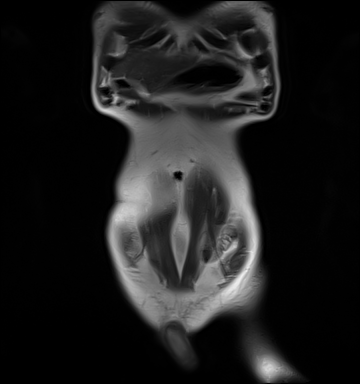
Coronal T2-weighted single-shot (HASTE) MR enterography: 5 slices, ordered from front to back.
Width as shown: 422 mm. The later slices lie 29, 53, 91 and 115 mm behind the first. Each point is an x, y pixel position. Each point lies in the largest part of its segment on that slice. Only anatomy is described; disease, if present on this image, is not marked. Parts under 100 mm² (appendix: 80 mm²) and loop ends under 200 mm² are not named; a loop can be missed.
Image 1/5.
Stomach (214, 74).
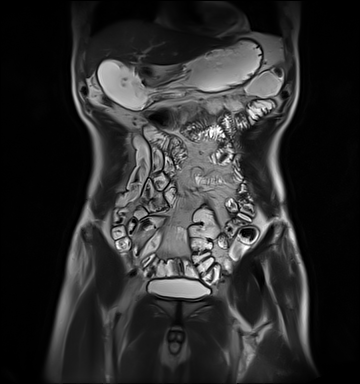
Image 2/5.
Stomach (221, 68), duodenum (144, 72), small intestine (jejunum and ileum) (212, 130), transverse colon (268, 83), sigmoid colon (201, 236).
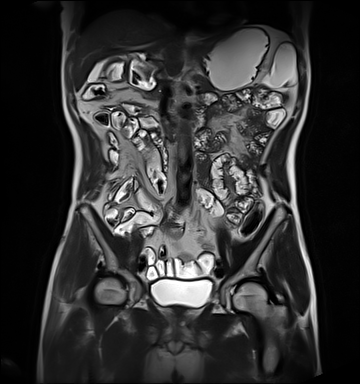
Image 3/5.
Stomach (233, 63), duodenum (140, 77), small intestine (jejunum and ileum) (280, 117), transverse colon (285, 60), descending colon (294, 80), sigmoid colon (208, 200).
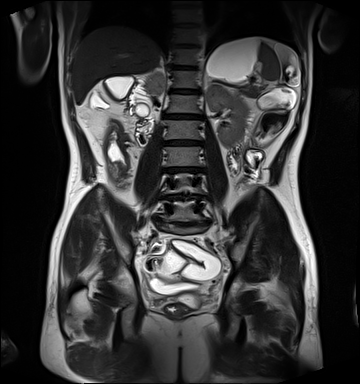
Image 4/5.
Stomach (234, 61), duodenum (138, 94), small intestine (jejunum and ileum) (234, 161), cecum (120, 178), ascending colon (114, 148), transverse colon (95, 102), descending colon (276, 105), sigmoid colon (201, 266), rectum (172, 261).
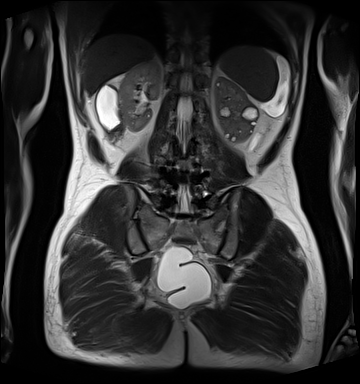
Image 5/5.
Ascending colon (106, 103), descending colon (274, 108), sigmoid colon (174, 248), rectum (186, 282).
Summary: stomach (images 1, 2, 3 and 4); duodenum (images 2, 3 and 4); small intestine (jejunum and ileum) (images 2, 3 and 4); cecum (image 4); ascending colon (images 4 and 5); transverse colon (images 2, 3 and 4); descending colon (images 3, 4 and 5); sigmoid colon (images 2, 3, 4 and 5); rectum (images 4 and 5).